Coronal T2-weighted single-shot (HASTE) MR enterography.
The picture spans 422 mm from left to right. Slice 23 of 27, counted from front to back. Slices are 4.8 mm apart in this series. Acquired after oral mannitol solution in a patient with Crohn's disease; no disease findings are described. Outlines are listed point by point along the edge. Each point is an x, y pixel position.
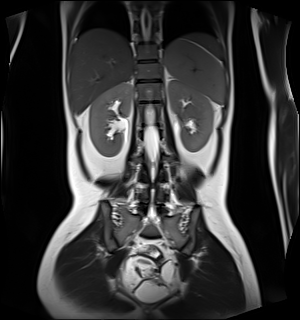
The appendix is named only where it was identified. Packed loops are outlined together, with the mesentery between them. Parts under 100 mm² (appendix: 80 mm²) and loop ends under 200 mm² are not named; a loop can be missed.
Small intestine: outline (136, 255) (143, 256) (152, 261) (156, 269) (151, 276) (140, 275) (136, 283) (129, 287) (123, 279) (124, 262) (126, 259).
The sigmoid colon occupies outline (168, 259) (172, 260) (174, 263) (174, 273) (170, 281) (163, 281) (159, 276) (159, 272) (162, 269) (162, 264).
The rectum appears in 2 parts: outline (158, 276) (163, 282) (165, 282) (164, 283) (169, 289) (169, 294) (162, 300) (153, 304) (140, 302) (133, 295) (132, 290) (138, 285) (142, 279) (154, 278); outline (146, 244) (156, 246) (161, 251) (163, 255) (162, 261) (155, 262) (150, 256) (137, 252) (137, 249).